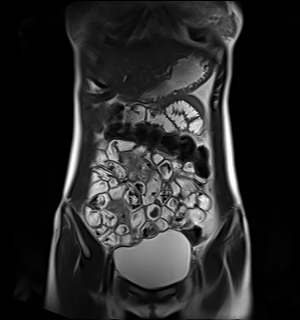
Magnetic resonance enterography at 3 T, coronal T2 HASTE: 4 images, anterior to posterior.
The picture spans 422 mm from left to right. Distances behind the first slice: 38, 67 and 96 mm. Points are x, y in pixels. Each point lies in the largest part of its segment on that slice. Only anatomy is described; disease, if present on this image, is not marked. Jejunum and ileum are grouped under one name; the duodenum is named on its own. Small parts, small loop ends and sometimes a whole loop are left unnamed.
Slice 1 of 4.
Stomach (189, 72), small bowel (203, 199), ascending colon (100, 116), transverse colon (184, 146), sigmoid colon (193, 235).
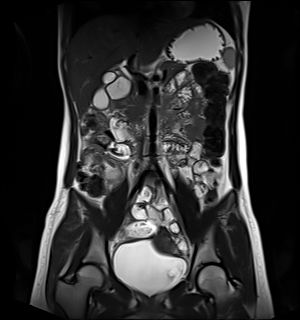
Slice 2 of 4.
Stomach (205, 41), duodenum (121, 87), small bowel (205, 168), cecum (90, 180), ascending colon (94, 137), transverse colon (216, 111), descending colon (205, 72), sigmoid colon (210, 199).
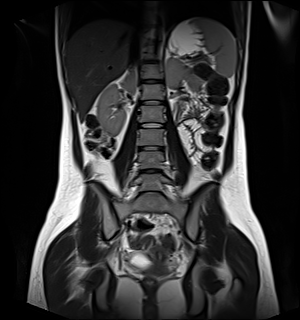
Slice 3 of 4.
Stomach (187, 38), small bowel (182, 128), ascending colon (96, 141), descending colon (218, 87), sigmoid colon (146, 243), rectum (151, 282).
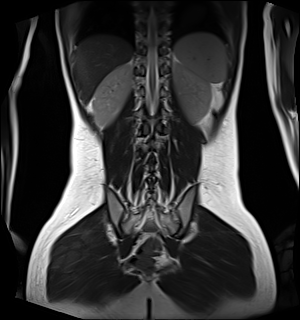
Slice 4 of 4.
Rectum (152, 247).
Summary: stomach on slices 1, 2 and 3; duodenum on slice 2; small bowel on slices 1, 2 and 3; cecum on slice 2; ascending colon on slices 1, 2 and 3; transverse colon on slices 1 and 2; descending colon on slices 2 and 3; sigmoid colon on slices 1, 2 and 3; rectum on slices 3 and 4.